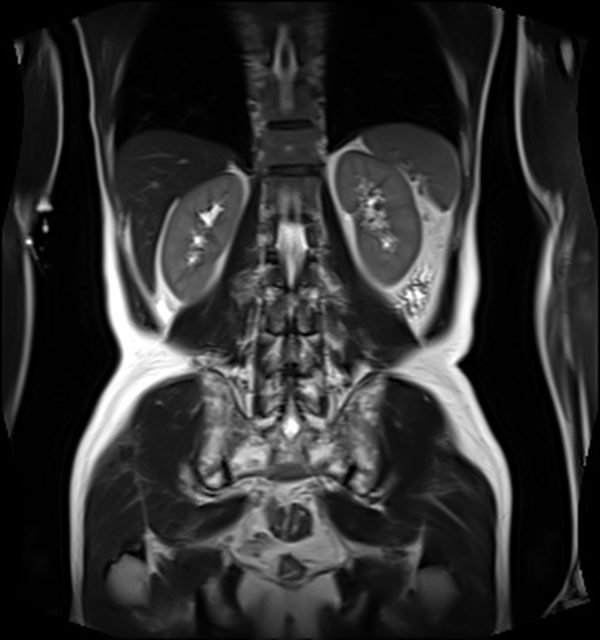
MR enterography, coronal T2-weighted HASTE.
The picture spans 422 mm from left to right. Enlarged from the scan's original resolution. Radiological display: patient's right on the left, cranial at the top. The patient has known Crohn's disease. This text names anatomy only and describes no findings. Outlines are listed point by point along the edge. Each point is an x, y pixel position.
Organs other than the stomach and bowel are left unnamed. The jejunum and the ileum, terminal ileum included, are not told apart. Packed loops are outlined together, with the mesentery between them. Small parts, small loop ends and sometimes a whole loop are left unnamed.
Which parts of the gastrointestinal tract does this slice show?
The slice passes through the small intestine on the patient's left, the sigmoid colon and the rectum.
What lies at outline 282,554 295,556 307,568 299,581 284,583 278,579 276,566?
Rectum.
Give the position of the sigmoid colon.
Outline 270,498 275,498 286,508 290,504 301,504 293,510 287,525 268,527 264,508.
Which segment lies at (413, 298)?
Small intestine.